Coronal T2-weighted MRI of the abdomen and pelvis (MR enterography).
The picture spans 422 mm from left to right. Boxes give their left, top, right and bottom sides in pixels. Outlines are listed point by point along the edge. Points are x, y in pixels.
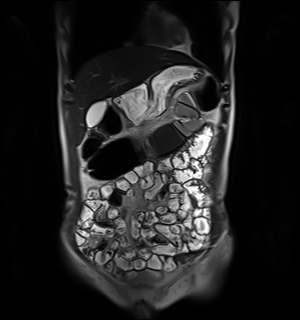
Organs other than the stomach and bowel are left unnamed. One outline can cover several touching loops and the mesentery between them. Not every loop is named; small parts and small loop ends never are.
The stomach lies at outline (192, 60) (198, 62) (204, 67) (203, 75) (197, 81) (177, 89) (170, 99) (167, 109) (158, 118) (139, 126) (132, 126) (127, 124) (126, 119) (112, 105) (111, 100) (113, 97) (133, 85) (139, 82) (147, 83) (152, 76) (169, 65) (184, 63).
The small intestine (jejunum and ileum) is seen at outline (206, 122) (211, 123) (213, 129) (213, 135) (209, 144) (210, 152) (207, 156) (208, 165) (204, 169) (201, 179) (207, 187) (206, 196) (209, 199) (211, 210) (211, 229) (208, 235) (208, 240) (196, 249) (190, 249) (188, 253) (176, 254) (174, 259) (177, 262) (177, 267) (170, 272) (145, 268) (138, 271) (125, 271) (118, 276) (114, 276) (107, 272) (102, 265) (87, 260) (78, 250) (73, 237) (80, 206) (86, 197) (87, 190) (90, 187) (99, 187) (108, 182) (113, 182) (117, 178) (130, 171) (134, 167) (141, 165) (147, 160) (154, 162) (158, 159) (171, 155) (185, 144) (188, 138) (199, 132), excluding the area inside outline (136, 184) (142, 190) (142, 197) (146, 201) (165, 200) (165, 204) (159, 204) (153, 209) (136, 211) (130, 216) (128, 226) (125, 219) (127, 210) (123, 207) (120, 209) (119, 207) (122, 204) (123, 196) (131, 198) (135, 195) (133, 186).
The transverse colon lies at outline (209, 75) (213, 76) (217, 82) (220, 96) (219, 102) (212, 110) (200, 112) (203, 121) (202, 126) (189, 136) (180, 148) (164, 157) (147, 158) (143, 162) (137, 164) (112, 179) (97, 180) (92, 178) (84, 170) (87, 166) (87, 162) (81, 157) (80, 151) (83, 142) (88, 136) (87, 129) (97, 125) (102, 120) (108, 109) (114, 110) (122, 122) (121, 131) (117, 134) (111, 135) (107, 140) (108, 142) (124, 136) (133, 136) (138, 139) (145, 138) (159, 126) (177, 119) (178, 117) (174, 112) (177, 97) (184, 91) (192, 92).
The sigmoid colon occupies outline (201, 250) (203, 251) (202, 253) (185, 264) (182, 264) (175, 259) (179, 254) (189, 254).